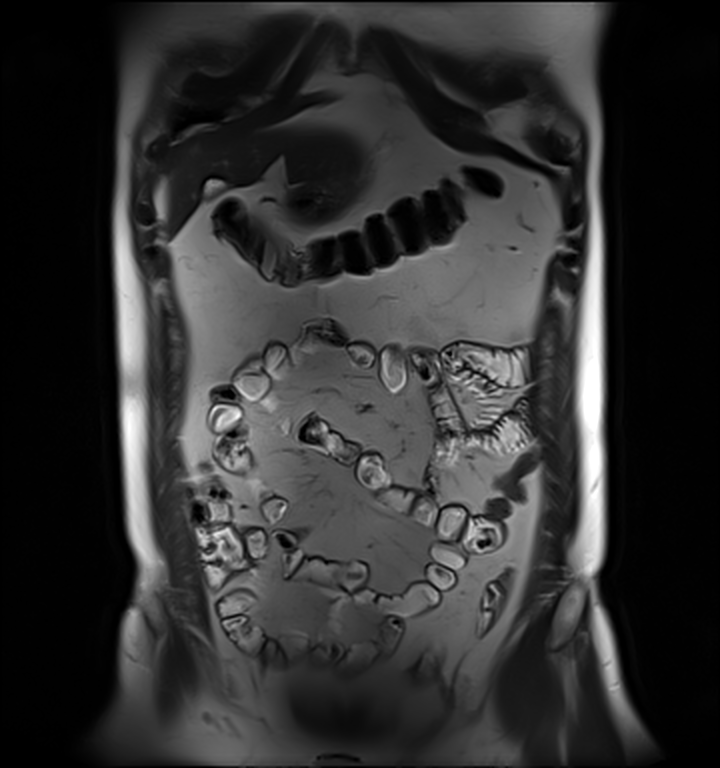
Bowel MRI (enterography), T2-weighted, coronal plane.
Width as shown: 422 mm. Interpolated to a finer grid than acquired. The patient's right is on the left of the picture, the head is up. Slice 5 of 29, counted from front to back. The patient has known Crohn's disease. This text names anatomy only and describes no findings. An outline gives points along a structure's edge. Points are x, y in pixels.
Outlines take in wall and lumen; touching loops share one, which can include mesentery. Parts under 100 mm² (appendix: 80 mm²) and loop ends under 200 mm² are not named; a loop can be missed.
The stomach is seen at outline (304, 184) (357, 184) (359, 195) (337, 219) (306, 227) (290, 221) (282, 205) (290, 190).
Small bowel: outline (326, 318) (335, 320) (350, 340) (367, 340) (376, 348) (386, 344) (441, 348) (452, 340) (475, 340) (492, 346) (531, 344) (537, 356) (533, 383) (508, 389) (497, 400) (502, 408) (509, 408) (518, 396) (529, 394) (529, 419) (539, 452) (537, 467) (523, 478) (527, 501) (514, 503) (507, 518) (505, 543) (493, 553) (470, 555) (467, 565) (457, 574) (457, 585) (443, 594) (441, 603) (405, 622) (405, 635) (395, 653) (365, 669) (314, 665) (307, 659) (285, 667) (264, 665) (242, 653) (226, 637) (214, 609) (214, 602) (235, 588) (240, 583) (238, 576) (252, 565) (234, 526) (272, 529) (258, 509) (256, 480) (289, 502) (289, 511) (277, 527) (301, 530) (301, 549) (306, 554) (340, 562) (367, 562) (371, 568) (369, 587) (378, 592) (401, 592) (422, 577) (430, 559) (428, 548) (434, 541) (434, 532) (429, 527) (380, 507) (356, 481) (351, 467) (314, 451) (296, 437) (300, 420) (315, 412) (362, 448) (377, 450) (398, 484) (419, 488) (432, 455) (434, 418) (415, 377) (409, 378) (401, 393) (392, 395) (380, 383) (375, 367) (358, 367) (343, 347) (322, 345) (273, 384) (275, 411) (266, 411) (259, 403) (241, 404) (243, 423) (249, 432) (247, 443) (255, 458) (253, 473) (249, 477) (232, 475) (212, 459) (214, 436) (206, 425) (208, 392) (218, 384) (227, 384) (240, 362) (259, 352) (270, 340) (289, 346) (306, 324), minus the area inside outline (454, 390) (465, 392) (479, 406) (475, 417) (471, 421) (464, 417) (456, 401), outline (468, 452) (515, 456) (511, 467) (493, 480) (497, 495) (490, 497) (479, 513) (459, 501) (442, 503) (438, 499) (442, 472) (453, 468), outline (272, 546) (281, 554) (281, 577) (286, 582) (311, 584) (325, 598) (329, 635) (310, 637) (300, 631) (278, 639) (254, 623) (252, 612) (264, 591) (260, 564) and outline (348, 604) (375, 610) (379, 621) (369, 635) (346, 643) (338, 634) (342, 629) (342, 610).
The cecum occupies outline (194, 526) (235, 528) (241, 545) (251, 558) (247, 571) (230, 579) (215, 593) (204, 585).
The ascending colon occupies outline (208, 478) (217, 478) (227, 490) (231, 506) (229, 525) (206, 527) (190, 523) (184, 486) (201, 484).
Transverse colon, 2 separate parts: outline (444, 176) (465, 194) (465, 223) (447, 245) (430, 247) (421, 255) (402, 255) (391, 267) (376, 269) (371, 275) (344, 273) (327, 283) (304, 281) (297, 287) (282, 287) (262, 279) (227, 243) (218, 241) (210, 227) (212, 208) (220, 200) (235, 196) (272, 230) (303, 248) (320, 236) (361, 230) (366, 216) (383, 214) (402, 196) (417, 198); outline (464, 164) (489, 168) (499, 174) (505, 184) (503, 195) (499, 199) (488, 199) (466, 187) (458, 173).
The descending colon is seen at outline (504, 568) (513, 568) (513, 585) (507, 603) (493, 627) (483, 637) (476, 637) (474, 624) (484, 586).
Sigmoid colon: outline (426, 648) (445, 648) (447, 651) (435, 675) (419, 693) (414, 693) (410, 687) (412, 666).